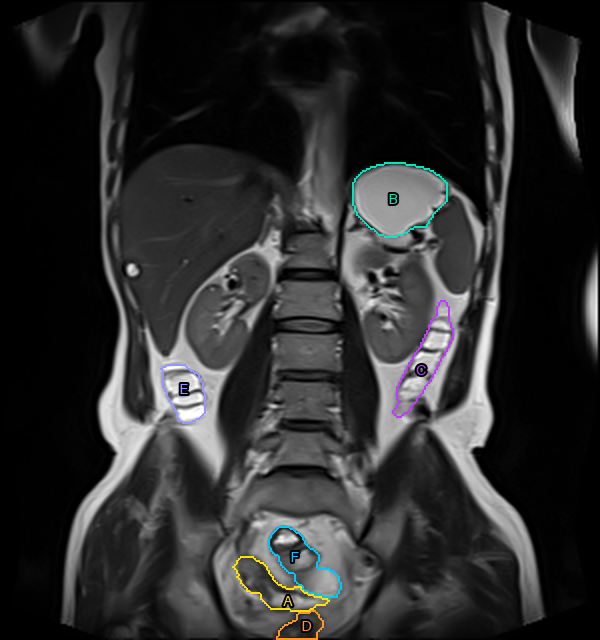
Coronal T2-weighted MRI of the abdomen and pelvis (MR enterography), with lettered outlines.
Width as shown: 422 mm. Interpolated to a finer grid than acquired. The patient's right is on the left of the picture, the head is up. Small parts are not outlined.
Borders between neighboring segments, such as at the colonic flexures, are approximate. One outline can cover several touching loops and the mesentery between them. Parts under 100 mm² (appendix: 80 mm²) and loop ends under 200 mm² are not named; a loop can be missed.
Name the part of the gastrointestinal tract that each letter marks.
A: small intestine
B: stomach
C: descending colon
D: rectum
E: ascending colon
F: sigmoid colon